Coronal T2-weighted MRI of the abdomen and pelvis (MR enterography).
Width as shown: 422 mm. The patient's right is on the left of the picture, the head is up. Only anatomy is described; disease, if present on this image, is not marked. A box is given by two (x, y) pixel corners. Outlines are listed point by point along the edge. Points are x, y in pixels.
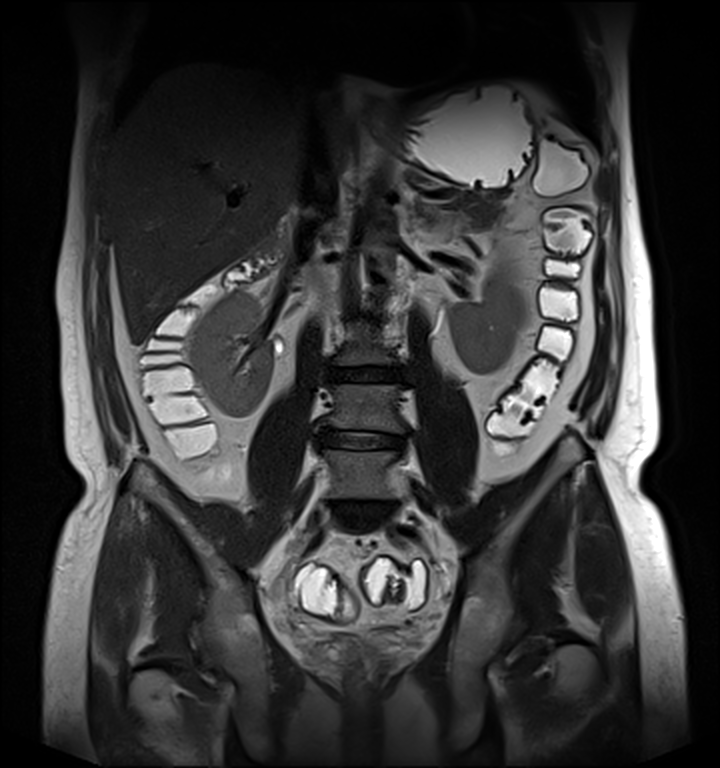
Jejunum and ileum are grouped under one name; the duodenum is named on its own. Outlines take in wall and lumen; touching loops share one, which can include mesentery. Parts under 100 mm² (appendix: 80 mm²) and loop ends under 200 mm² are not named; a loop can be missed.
Seen on this image: the stomach, the duodenum to the right of the midline, the ascending colon to the right of the midline, the transverse colon on both sides of the midline, the descending colon to the left of the midline, the sigmoid colon on both sides of the midline and the rectum.
The stomach occupies box (388, 80)-(535, 195).
The duodenum is seen at outline (270, 238) (277, 238) (287, 246) (283, 263) (259, 283) (233, 291) (220, 289) (218, 280) (222, 272).
The ascending colon occupies outline (176, 302) (199, 308) (189, 334) (187, 363) (197, 374) (195, 389) (201, 401) (221, 428) (213, 451) (191, 461) (174, 459) (138, 391) (140, 352).
Transverse colon, 2 separate parts: outline (208, 282) (213, 282) (215, 293) (203, 313) (198, 315) (200, 308) (197, 305) (188, 307) (180, 300) (189, 296) (194, 288); box (528, 132)-(591, 199).
Descending colon: outline (576, 202) (595, 208) (593, 245) (581, 262) (579, 289) (583, 311) (577, 343) (561, 385) (543, 410) (533, 435) (498, 439) (484, 431) (486, 414) (500, 390) (532, 357) (542, 323) (536, 301) (536, 290) (544, 279) (540, 266) (546, 255) (540, 214) (546, 206).
The sigmoid colon lies in 2 separate regions: box (284, 560)-(363, 627); box (354, 552)-(429, 613).
The rectum is seen at box (338, 638)-(389, 695).